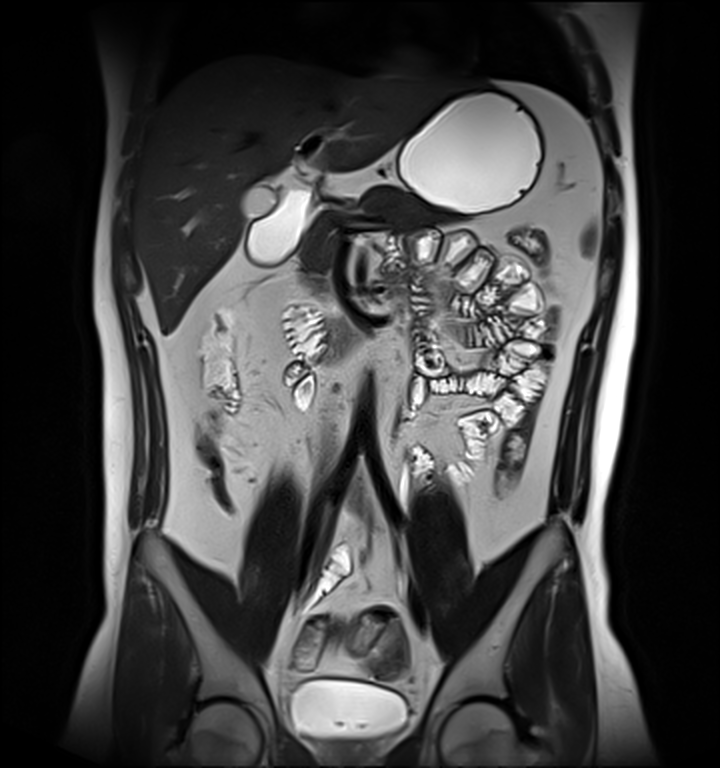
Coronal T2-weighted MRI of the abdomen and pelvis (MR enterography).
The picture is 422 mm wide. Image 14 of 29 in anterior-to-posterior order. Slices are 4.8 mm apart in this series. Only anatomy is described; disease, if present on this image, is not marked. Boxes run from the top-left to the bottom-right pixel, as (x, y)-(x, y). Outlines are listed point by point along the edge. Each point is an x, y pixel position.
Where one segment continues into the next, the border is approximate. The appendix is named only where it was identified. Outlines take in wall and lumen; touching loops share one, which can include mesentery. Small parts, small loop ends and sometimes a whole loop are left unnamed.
The stomach is seen at box (396, 86)-(545, 215).
Duodenum, 2 separate parts: outline (292, 174) (299, 174) (306, 182) (317, 180) (311, 211) (317, 212) (322, 204) (323, 207) (307, 224) (297, 253) (275, 269) (262, 269) (244, 257) (242, 240) (250, 220) (280, 205) (282, 182); box (386, 226)-(443, 275).
Jejunum/ileum, 4 separate parts: box (280, 306)-(327, 413); outline (340, 544) (349, 546) (353, 556) (353, 569) (349, 577) (340, 579) (329, 595) (318, 597) (309, 611) (302, 611) (310, 601) (324, 568) (330, 565) (336, 546); box (404, 444)-(435, 491); outline (454, 228) (469, 228) (479, 238) (480, 246) (491, 248) (496, 260) (511, 254) (529, 264) (531, 281) (545, 292) (543, 309) (537, 315) (545, 318) (549, 326) (545, 339) (537, 342) (541, 358) (537, 363) (547, 372) (541, 384) (543, 389) (540, 387) (535, 399) (523, 404) (523, 413) (515, 423) (504, 425) (495, 437) (485, 440) (481, 471) (461, 487) (442, 473) (444, 466) (466, 461) (458, 420) (476, 408) (489, 408) (492, 400) (462, 393) (434, 397) (415, 415) (406, 411) (408, 382) (414, 373) (410, 286) (414, 274) (432, 264) (437, 266) (438, 282) (454, 279) (452, 268) (440, 261) (444, 232), excluding the area inside outline (450, 308) (462, 318) (479, 318) (477, 325) (468, 325) (457, 317) (449, 320) (449, 329) (456, 342) (470, 348) (493, 348) (479, 358) (479, 369) (452, 369) (450, 358) (440, 347) (440, 330) (433, 319) (428, 319) (428, 312) (445, 312).
Appendix: outline (202, 444) (213, 446) (225, 462) (225, 489) (235, 504) (233, 515) (222, 511) (206, 485) (210, 470) (196, 453) (196, 448).
The cecum occupies box (194, 408)-(223, 447).
The ascending colon is seen at box (198, 344)-(241, 415).
The transverse colon occupies box (202, 308)-(235, 351).
The descending colon lies in 3 separate regions: outline (540, 388) (543, 395) (535, 410) (521, 481) (513, 495) (502, 501) (498, 499) (494, 486) (504, 434) (524, 419) (526, 408) (534, 403); outline (522, 224) (533, 224) (549, 236) (551, 273) (547, 277) (538, 273) (538, 268) (523, 251) (504, 239) (504, 232) (510, 226); outline (554, 304) (561, 308) (559, 331) (553, 340) (555, 357) (551, 363) (546, 363) (540, 357) (540, 350) (546, 343) (546, 334) (550, 327) (546, 321) (546, 312).
The sigmoid colon occupies box (288, 604)-(411, 683).